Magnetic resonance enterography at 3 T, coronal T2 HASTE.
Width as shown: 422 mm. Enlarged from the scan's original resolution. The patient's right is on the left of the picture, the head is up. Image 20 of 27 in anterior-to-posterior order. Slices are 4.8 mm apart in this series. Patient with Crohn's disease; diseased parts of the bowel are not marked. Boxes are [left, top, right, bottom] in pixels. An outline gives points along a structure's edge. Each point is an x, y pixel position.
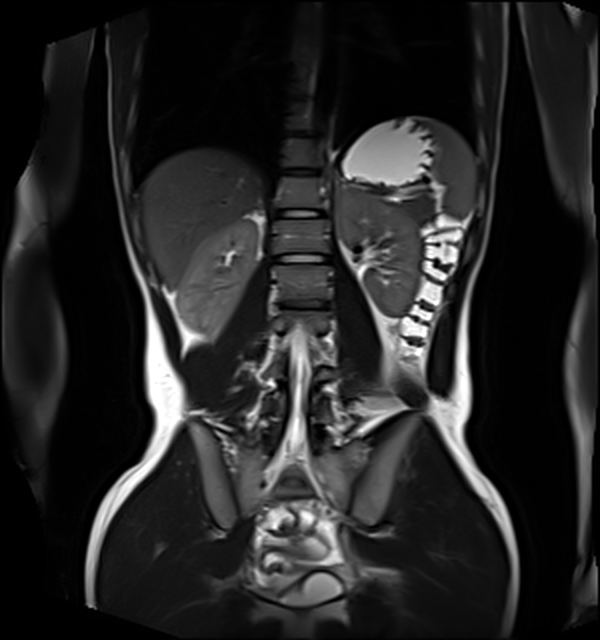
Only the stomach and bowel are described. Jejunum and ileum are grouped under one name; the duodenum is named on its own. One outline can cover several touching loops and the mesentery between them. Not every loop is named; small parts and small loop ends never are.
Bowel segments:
- Stomach: box [338, 116, 437, 191]
- Small intestine: box [260, 548, 297, 575]
- Descending colon: outline 438,210 453,216 463,226 461,259 445,286 443,303 435,312 423,355 415,363 402,365 398,361 390,328 406,313 418,287 418,264 422,257 418,228 431,220
- Sigmoid colon: outline 276,504 289,504 292,512 307,512 329,520 337,530 339,553 343,556 343,563 334,563 327,567 308,567 308,558 328,555 328,544 315,535 272,535 264,527 264,512 269,512
- Rectum: outline 306,536 313,536 314,538 317,538 320,542 323,542 325,544 325,549 327,550 327,555 322,555 321,557 308,557 307,559 300,559 299,561 302,564 305,564 308,568 319,568 320,570 323,570 324,568 329,568 332,572 335,572 343,580 343,583 345,584 345,593 343,594 343,597 341,599 338,599 337,601 332,601 331,603 326,603 325,605 318,605 317,607 312,607 311,609 290,609 289,607 284,607 283,605 280,605 280,602 276,597 276,592 273,589 270,589 266,585 266,580 269,580 270,578 279,578 280,576 285,576 286,578 293,578 294,576 298,575 298,572 300,571 300,562 298,561 298,558 294,555 294,552 291,549 288,549 287,547 284,546 290,545 290,540 288,538 305,538